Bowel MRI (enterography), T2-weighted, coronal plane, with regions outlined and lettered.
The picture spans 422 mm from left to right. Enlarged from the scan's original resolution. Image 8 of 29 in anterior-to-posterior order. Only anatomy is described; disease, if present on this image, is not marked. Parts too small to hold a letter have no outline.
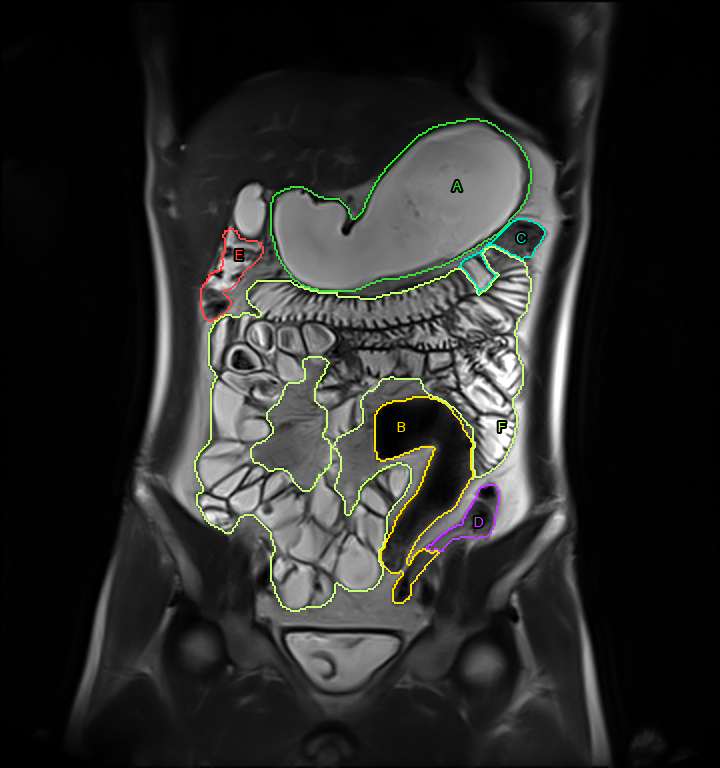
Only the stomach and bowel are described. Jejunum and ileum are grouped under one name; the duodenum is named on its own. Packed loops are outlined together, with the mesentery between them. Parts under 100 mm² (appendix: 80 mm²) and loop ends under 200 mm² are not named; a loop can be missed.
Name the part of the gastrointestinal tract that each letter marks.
A: stomach
B: sigmoid colon
C: transverse colon
D: descending colon
E: ascending colon
F: small intestine (jejunum and ileum)